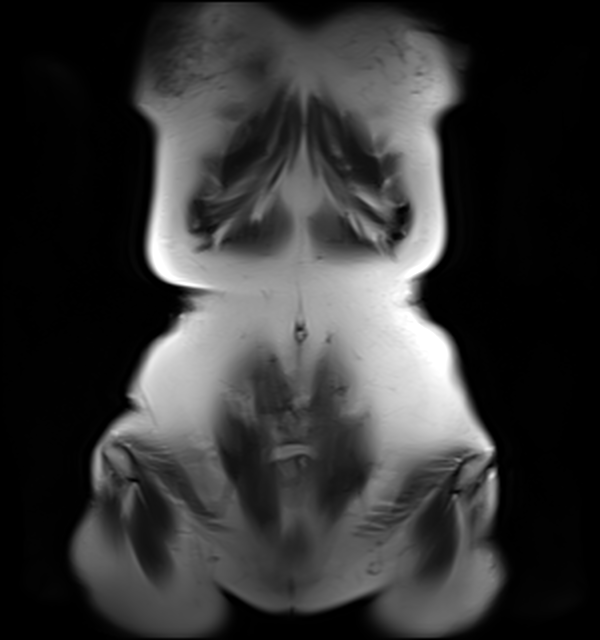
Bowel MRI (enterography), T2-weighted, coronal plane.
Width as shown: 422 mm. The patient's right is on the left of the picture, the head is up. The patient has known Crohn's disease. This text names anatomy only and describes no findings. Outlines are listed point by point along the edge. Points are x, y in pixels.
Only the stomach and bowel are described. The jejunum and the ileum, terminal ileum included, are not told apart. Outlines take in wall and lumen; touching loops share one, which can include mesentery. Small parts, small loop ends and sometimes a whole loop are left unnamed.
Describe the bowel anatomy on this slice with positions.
None of the segments from stomach to rectum is seen here.